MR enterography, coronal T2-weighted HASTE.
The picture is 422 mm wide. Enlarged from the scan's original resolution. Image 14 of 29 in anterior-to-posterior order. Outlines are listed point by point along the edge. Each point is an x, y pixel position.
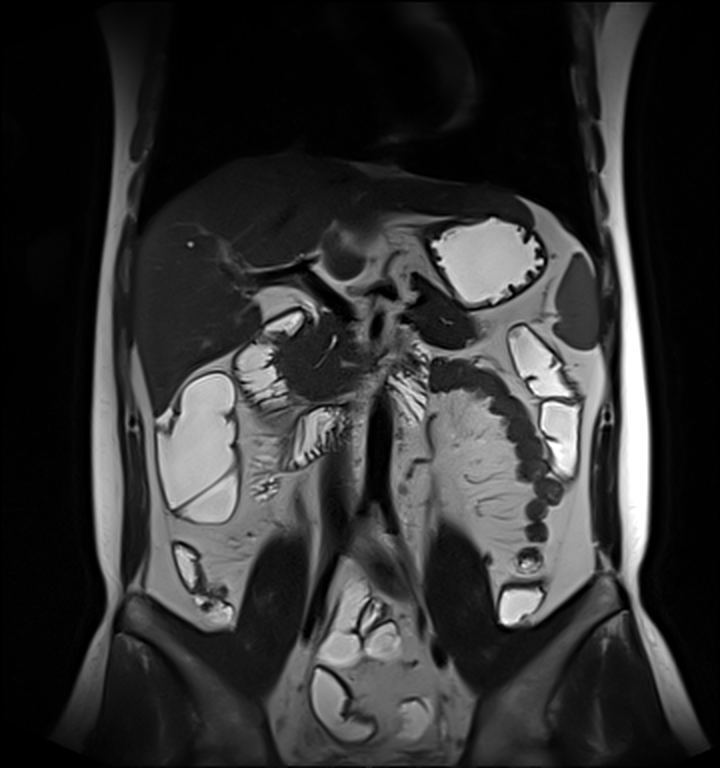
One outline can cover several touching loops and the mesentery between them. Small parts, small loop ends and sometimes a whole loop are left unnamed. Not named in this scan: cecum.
{"stomach": "outline 486,214 499,214 531,226 545,244 547,267 531,287 513,299 497,307 470,311 454,301 430,263 418,234 434,222", "duodenum": "outline 294,306 301,306 307,319 293,337 281,344 277,354 277,363 295,398 291,415 316,404 355,402 363,408 363,419 343,443 319,459 301,469 284,471 280,467 280,434 264,423 244,399 232,375 232,356 270,318; outline 410,328 429,346 429,361 425,365 410,361 396,367 383,374 385,381 366,375 366,366 402,351", "small intestine": "outline 172,540 183,540 199,550 207,581 212,586 219,586 217,591 227,596 225,599 235,610 231,625 210,625 194,598 184,589 170,555; outline 278,450 279,467 283,470 277,472 279,489 271,499 258,503 250,495 250,482 264,470 276,471 272,458; outline 354,576 361,576 371,593 389,606 403,640 401,653 393,661 364,659 349,669 334,671 314,661 314,650 326,631 342,588; outline 432,356 452,360 461,358 475,362 480,368 493,370 507,389 523,402 537,435 543,440 547,465 551,473 563,482 565,493 563,499 547,512 545,523 549,537 537,546 543,554 543,565 537,573 520,575 516,571 516,554 530,545 524,533 524,508 534,492 529,483 516,479 514,446 506,439 500,418 488,411 483,399 461,389 428,393 429,409 423,412 417,425 406,425 394,409 394,394 386,387 384,374 410,362 427,366", "ascending colon": "outline 210,370 223,370 235,384 237,443 241,452 239,503 231,519 219,525 174,517 162,501 154,467 154,418 178,397 188,380", "descending colon": "outline 540,576 549,580 541,607 515,625 502,625 496,619 496,600 502,584; outline 518,322 527,324 561,356 565,373 583,394 581,459 579,473 571,483 564,483 550,469 544,438 538,429 538,400 516,375 510,361 506,332", "sigmoid colon": "outline 316,664 333,670 351,691 308,691 310,672; outline 406,698 423,698 435,712 431,727 415,743 404,743 396,737 398,704", "rectum": "outline 308,692 351,692 351,709 373,716 377,733 363,747 344,747 336,743 314,719 308,705"}